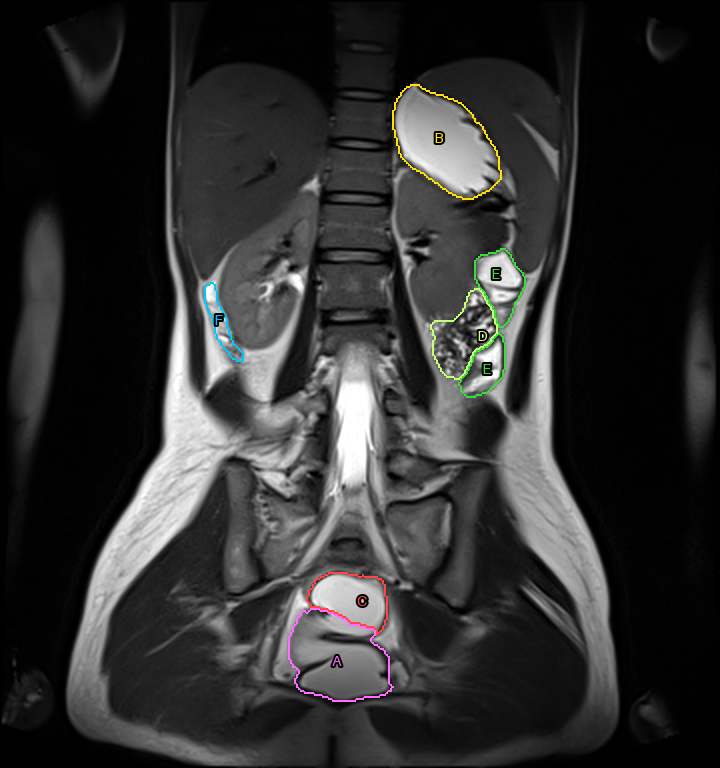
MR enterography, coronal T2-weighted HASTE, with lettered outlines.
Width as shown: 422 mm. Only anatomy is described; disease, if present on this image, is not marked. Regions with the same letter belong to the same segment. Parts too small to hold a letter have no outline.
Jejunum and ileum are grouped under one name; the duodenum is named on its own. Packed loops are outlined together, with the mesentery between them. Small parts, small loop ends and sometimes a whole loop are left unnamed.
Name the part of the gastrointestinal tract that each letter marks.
A: rectum
B: stomach
C: sigmoid colon
D: small intestine
E: descending colon
F: ascending colon